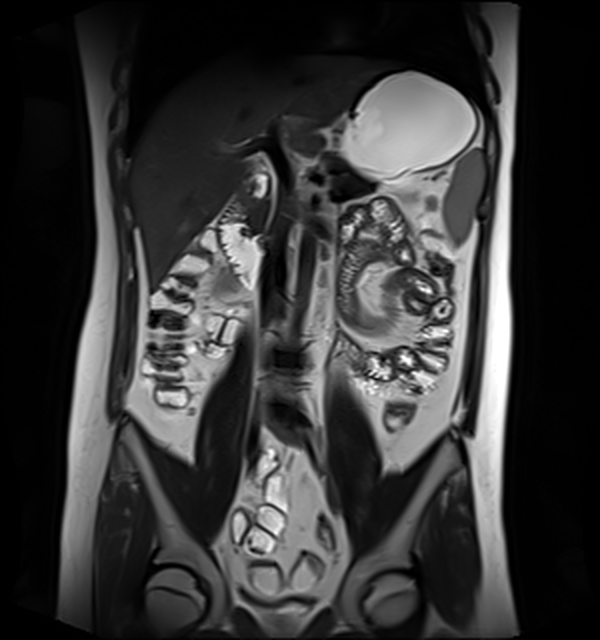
Bowel MRI (enterography), T2-weighted, coronal plane.
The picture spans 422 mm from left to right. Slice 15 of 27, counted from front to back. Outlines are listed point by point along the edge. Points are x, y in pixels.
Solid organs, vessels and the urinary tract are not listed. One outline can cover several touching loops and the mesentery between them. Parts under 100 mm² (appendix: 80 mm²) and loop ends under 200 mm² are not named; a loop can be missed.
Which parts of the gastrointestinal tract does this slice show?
The slice passes through the stomach to the left of the midline, the duodenum on both sides of the midline, the small intestine on both sides of the midline, the ascending colon to the right of the midline, the descending colon to the left of the midline and the sigmoid colon.
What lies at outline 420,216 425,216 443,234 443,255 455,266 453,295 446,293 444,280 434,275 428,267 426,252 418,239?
Descending colon.
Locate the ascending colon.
Outline 202,228 215,228 217,253 211,258 211,267 197,280 193,292 195,309 183,328 189,334 187,341 193,353 181,366 181,375 183,385 193,399 181,409 160,409 154,405 138,373 148,343 144,334 150,329 146,325 148,290 168,273 170,266 186,250 194,247.
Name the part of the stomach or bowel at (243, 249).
Duodenum.
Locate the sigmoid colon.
Outline 300,550 309,550 325,562 323,577 311,589 284,589 273,597 264,597 248,583 248,560 271,558 279,562 287,576; outline 320,512 325,514 333,528 333,549 326,549 316,537 316,516.
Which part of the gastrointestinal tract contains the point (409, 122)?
Stomach.
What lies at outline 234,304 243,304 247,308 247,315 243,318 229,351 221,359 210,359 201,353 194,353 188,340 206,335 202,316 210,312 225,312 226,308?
Small intestine.